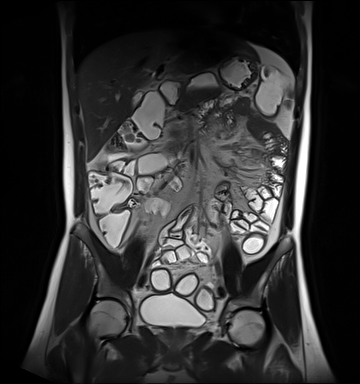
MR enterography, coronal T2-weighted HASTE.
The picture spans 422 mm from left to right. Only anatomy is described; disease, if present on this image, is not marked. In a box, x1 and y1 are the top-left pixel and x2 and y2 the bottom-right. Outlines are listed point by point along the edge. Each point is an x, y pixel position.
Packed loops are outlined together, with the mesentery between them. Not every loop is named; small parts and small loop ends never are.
This slice shows the stomach, the duodenum, the jejunum/ileum on both sides, the cecum on the right side, the ascending colon on the right side, the transverse colon on both sides, the descending colon on the left side and the sigmoid colon on both sides.
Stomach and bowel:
- Stomach: outline 238,54 256,55 259,59 258,75 248,86 240,90 234,90 222,85 217,95 203,98 193,98 187,94 186,84 191,77 207,71 215,74 217,77 220,66 232,56
- Duodenum: box x1=157 y1=80 x2=182 y2=106; box x1=163 y1=144 x2=185 y2=159; outline 209,100 214,101 215,105 213,108 208,110 202,120 200,120 197,117 197,114 199,110
- Jejunum/ileum: outline 164,171 166,174 169,172 177,174 182,180 182,187 179,191 173,191 166,186 156,193 159,197 170,203 170,210 166,216 146,213 141,207 130,209 125,206 126,202 134,192 135,177 153,176; outline 190,206 194,207 196,210 188,222 193,224 198,234 205,238 213,251 212,258 206,264 192,263 187,260 171,264 165,263 150,269 153,252 157,247 159,231 180,212; outline 227,94 248,97 251,107 258,114 275,123 288,141 282,192 274,220 265,233 253,231 234,236 230,233 226,224 221,222 215,225 207,216 209,200 213,196 216,186 221,181 228,181 230,184 229,191 233,207 242,211 249,211 241,187 257,187 265,177 266,171 263,162 251,153 251,149 262,150 263,147 248,131 246,127 247,118 240,116 235,127 228,129 214,116 212,109 215,107 216,103 211,99
- Cecum: outline 123,207 127,207 130,210 131,216 121,243 118,247 113,248 107,244 98,229 95,216 107,217 110,214 114,215
- Ascending colon: outline 101,163 105,163 112,172 129,177 133,183 132,193 125,203 118,206 114,214 110,213 107,216 97,216 93,213 86,179 88,170
- Transverse colon: outline 150,90 157,90 160,97 167,104 166,117 161,135 153,140 147,149 131,156 136,158 146,153 160,152 175,160 173,164 161,172 131,178 110,170 106,163 105,145 116,133 118,128 130,118 144,93; outline 264,65 273,66 280,71 272,79 261,81 259,80 259,72 260,68
- Descending colon: box x1=241 y1=232 x2=267 y2=254; outline 280,72 287,76 288,83 277,114 274,117 268,118 263,116 256,108 253,100 254,92 259,81 270,81
- Sigmoid colon: outline 157,267 165,267 170,271 173,286 179,277 189,272 194,272 198,276 198,289 207,282 213,283 213,292 216,298 215,310 213,312 206,312 198,308 194,303 195,291 189,296 177,294 172,287 165,292 154,291 149,281 149,276 151,270